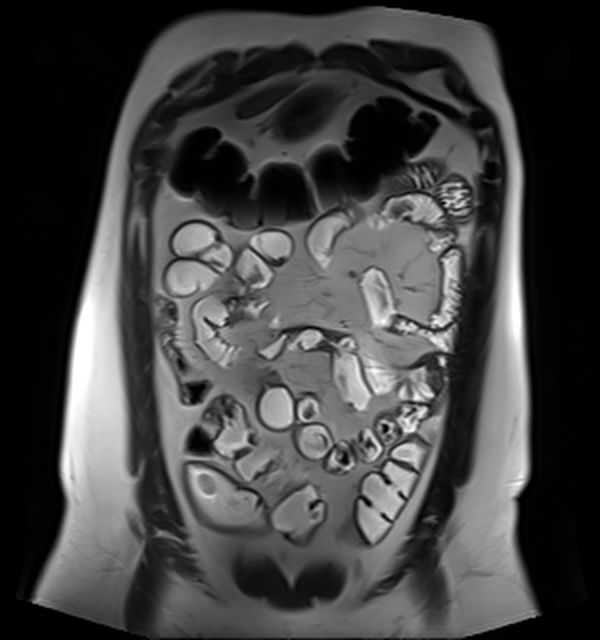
MR enterography, coronal T2-weighted HASTE.
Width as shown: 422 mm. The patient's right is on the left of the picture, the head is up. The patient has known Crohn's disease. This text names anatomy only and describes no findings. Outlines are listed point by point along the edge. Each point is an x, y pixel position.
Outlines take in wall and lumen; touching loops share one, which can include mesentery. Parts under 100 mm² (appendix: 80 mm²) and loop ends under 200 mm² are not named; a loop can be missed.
The stomach occupies outline 308,84 329,84 339,92 341,99 331,119 313,137 299,143 282,143 274,137 272,116 286,98.
Small intestine, 2 separate parts: outline 426,158 437,158 445,164 448,172 461,174 471,184 475,200 471,219 459,228 457,234 457,243 465,252 467,264 463,284 465,297 449,362 449,383 439,396 435,415 426,419 413,435 402,437 391,447 386,447 377,461 358,463 343,475 324,471 319,461 304,459 296,451 291,429 272,431 258,421 256,400 262,391 266,372 273,370 294,396 302,392 317,394 321,402 317,419 331,430 334,440 355,438 362,428 374,421 376,414 393,410 398,405 396,396 393,393 378,395 369,402 365,411 354,411 342,401 332,381 329,353 294,349 284,351 273,361 256,355 256,346 268,339 268,332 266,324 255,319 242,319 219,330 226,342 241,348 241,355 229,367 216,365 206,359 192,339 190,306 204,295 201,291 189,297 171,298 179,310 175,341 191,364 193,375 211,382 209,393 199,405 182,405 174,374 158,341 156,298 166,295 162,289 162,272 174,257 168,247 168,238 172,230 186,220 205,220 213,224 234,248 243,246 252,234 264,228 281,228 291,234 295,242 293,255 275,270 273,281 263,290 279,316 282,328 319,326 347,332 355,338 357,353 362,358 373,358 388,368 405,368 434,349 419,335 396,335 374,329 368,321 366,306 358,289 358,276 368,266 377,266 389,278 400,314 425,324 436,307 440,295 440,268 438,258 426,247 428,232 407,221 394,221 383,229 376,229 374,225 376,212 390,193 390,184 405,174 414,162, not counting the area inside outline 226,276 227,279 225,280 225,289 223,291 216,291 214,288 218,285 218,282 222,278 225,278; outline 350,204 357,206 363,212 363,217 353,227 337,236 329,265 320,267 306,251 304,234 320,214.
The transverse colon lies at outline 382,94 397,96 416,110 435,114 441,120 441,127 427,147 367,201 326,209 297,223 242,231 226,225 219,217 204,213 195,201 176,195 168,185 168,170 176,146 180,138 194,128 219,128 226,140 245,152 252,174 257,174 268,162 293,162 305,168 308,158 320,146 341,146 356,108.
The descending colon is seen at outline 412,436 421,436 431,449 413,493 407,498 399,517 390,523 379,509 368,505 358,495 360,480 368,472 379,470 388,459 388,452.
Sigmoid colon, 2 separate parts: outline 218,396 241,400 249,408 263,437 279,450 281,461 273,464 271,473 256,479 253,487 246,485 246,488 255,490 268,506 273,506 282,492 301,484 302,480 311,482 319,490 321,499 327,504 327,517 307,545 294,545 275,531 261,535 220,535 198,527 190,517 180,477 182,444 192,429 198,410, not counting the area inside outline 214,456 221,456 222,458 229,460 229,467 231,468 233,475 237,479 234,479 225,469 222,469 221,467 218,467 215,463 212,463 210,461 210,458 213,458; outline 358,496 368,506 379,510 391,524 387,535 371,547 352,543 340,535 342,528 352,519 354,502.